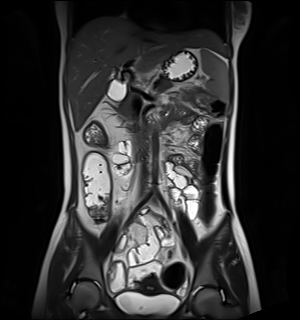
Coronal T2-weighted single-shot (HASTE) MR enterography.
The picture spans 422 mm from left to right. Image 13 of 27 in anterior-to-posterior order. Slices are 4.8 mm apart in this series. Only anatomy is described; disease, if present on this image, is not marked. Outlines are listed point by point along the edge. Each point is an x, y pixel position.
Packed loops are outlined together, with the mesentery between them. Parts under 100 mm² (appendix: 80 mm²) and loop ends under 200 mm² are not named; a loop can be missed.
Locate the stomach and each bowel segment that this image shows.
The stomach lies at outline 179,50 187,50 191,52 197,59 197,68 189,78 182,81 173,81 164,74 162,65 166,59.
The duodenum appears in 2 parts: outline 113,78 123,78 127,83 127,96 120,102 113,101 106,94 108,83; outline 165,105 170,105 167,116 159,124 157,128 151,128 147,123 147,117 151,113 160,111 162,107.
The small intestine lies in 4 separate regions: outline 146,206 149,208 146,217 152,225 158,225 162,217 165,218 168,222 175,243 172,257 162,264 162,269 159,276 153,273 149,274 140,281 137,281 132,287 127,286 117,292 113,292 109,288 110,267 112,263 116,260 122,260 125,263 125,268 127,269 127,253 129,249 145,242 147,228 138,222 137,215 140,210; outline 126,139 129,139 132,143 132,152 130,156 131,170 125,175 119,176 112,168 113,164 111,156 117,151 118,142; outline 124,232 126,233 127,242 122,251 118,251 117,245 121,235; outline 194,86 202,88 212,96 212,100 209,103 209,111 215,118 212,119 200,140 199,203 197,205 196,217 190,219 185,212 171,204 171,199 168,193 167,177 164,171 164,162 171,154 189,154 192,152 187,145 187,141 192,134 190,126 183,124 177,120 170,120 167,117 171,108 170,104 173,105 176,102 179,102 185,106 192,107 188,102 181,99 180,93 183,89 188,90.
The cecum lies at outline 105,204 108,206 110,210 107,221 95,223 93,219 88,214 87,208 92,205 101,207.
The ascending colon occupies outline 92,150 103,154 109,164 112,176 110,206 106,202 101,206 92,204 86,207 84,204 81,165 84,155.
Transverse colon, 2 separate parts: outline 93,119 100,122 101,125 103,126 106,135 109,139 108,147 103,148 85,144 82,137 82,132 89,122; outline 216,100 222,101 226,106 225,111 220,115 217,115 210,110 210,104.
The descending colon is seen at outline 213,122 221,124 223,140 220,165 215,180 216,205 214,217 208,225 205,225 198,217 198,205 203,199 203,182 201,179 201,140 207,128.
The sigmoid colon is seen at outline 177,261 182,262 186,267 185,278 181,286 176,289 170,289 163,284 160,275 167,265.